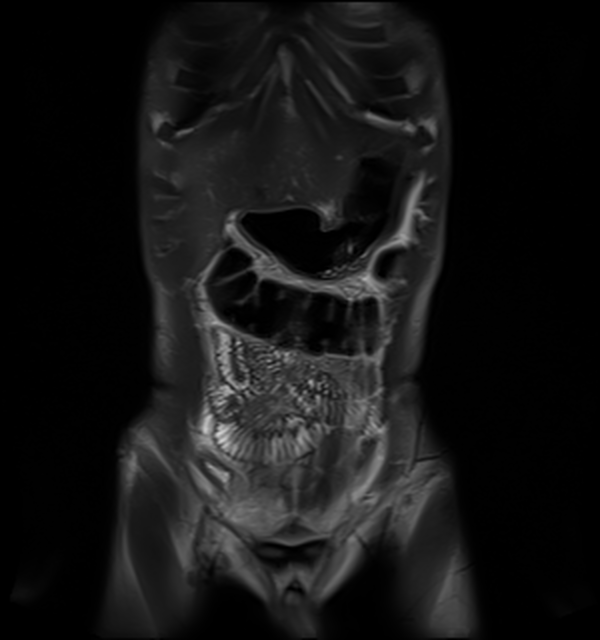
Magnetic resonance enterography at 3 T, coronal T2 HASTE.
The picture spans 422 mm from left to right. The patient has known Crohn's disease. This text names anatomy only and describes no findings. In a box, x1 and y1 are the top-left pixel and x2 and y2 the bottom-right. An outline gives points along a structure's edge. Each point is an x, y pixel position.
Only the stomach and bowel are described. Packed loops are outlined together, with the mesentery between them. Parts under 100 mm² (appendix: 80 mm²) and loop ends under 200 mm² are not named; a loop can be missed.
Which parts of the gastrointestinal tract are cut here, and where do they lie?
Seen on this image: the stomach on both sides of the midline, the small intestine (jejunum and ileum) on both sides of the midline, the transverse colon on both sides of the midline and the sigmoid colon to the left of the midline.
The stomach lies at outline 366,154 397,156 401,171 415,172 415,181 405,196 399,227 391,237 371,250 361,271 341,279 300,277 238,231 236,216 240,212 294,206 317,210 326,228 337,226 344,219 344,200 358,181 360,158.
Small intestine (jejunum and ileum), 2 separate parts: outline 216,326 252,344 303,350 301,355 306,360 315,362 336,378 340,377 340,370 332,365 336,360 361,362 373,370 375,389 357,403 361,406 362,418 368,406 375,406 379,425 358,431 349,438 351,451 333,476 331,495 323,505 314,503 307,511 298,509 294,505 298,488 294,487 289,494 291,509 283,515 268,513 262,507 250,478 207,435 198,433 194,427 204,376 216,373 212,339 212,328, excluding the area inside outline 280,398 285,400 291,409 285,413 272,413 270,406, outline 318,448 321,448 321,453 317,458 317,471 321,475 316,475 312,479 308,472 310,471 310,464 312,463 314,454 and outline 268,470 277,470 279,472 277,483 268,483 268,480 266,479 266,472; outline 204,452 211,452 233,470 235,479 231,493 222,491 202,471 200,456.
The transverse colon lies in 2 separate regions: outline 224,238 231,238 234,246 243,248 251,256 251,269 260,280 273,278 312,292 331,292 346,300 366,296 377,298 379,323 375,328 375,349 371,353 360,351 355,355 316,355 297,347 280,347 220,321 212,311 204,282 222,251; box x1=372 y1=246 x2=405 y2=283.
Sigmoid colon: outline 372,436 379,438 375,459 355,483 341,495 334,497 334,476 340,468 352,463 356,452 362,447 362,442.